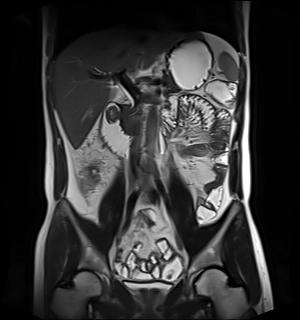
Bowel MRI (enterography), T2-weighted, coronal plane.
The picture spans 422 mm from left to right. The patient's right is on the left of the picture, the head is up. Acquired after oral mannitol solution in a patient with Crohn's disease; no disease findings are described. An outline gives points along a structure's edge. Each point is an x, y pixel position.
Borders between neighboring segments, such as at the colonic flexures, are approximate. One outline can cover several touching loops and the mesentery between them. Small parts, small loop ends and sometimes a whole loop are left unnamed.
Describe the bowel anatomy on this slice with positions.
Seen on this image: the stomach on both sides of the midline, the duodenum on both sides of the midline, the jejunum/ileum on both sides of the midline, the cecum on the patient's right, the ascending colon on the patient's right, the transverse colon on the patient's left and the sigmoid colon.
The stomach lies in 2 separate regions: outline 112,104 117,106 119,112 117,120 114,123 108,121 105,116 107,108; outline 193,38 203,39 209,45 213,53 214,62 208,78 199,88 190,91 181,90 174,83 166,67 165,57 180,41.
Duodenum, 2 separate parts: outline 110,101 124,104 120,112 116,104 110,104 104,112 104,116 107,121 112,124 116,123 118,118 119,118 122,127 127,133 132,136 133,138 131,142 129,154 125,158 118,157 115,154 112,153 103,144 99,135 98,129 100,118 105,106; outline 167,100 168,100 173,109 173,114 167,129 167,133 164,136 159,130 161,124 159,109.
Jejunum/ileum, 2 separate parts: outline 138,241 142,243 141,248 137,252 139,257 146,259 151,252 156,252 158,254 161,265 159,278 137,280 125,278 115,271 113,261 117,251 120,249 122,250 120,257 122,261 124,261 135,242; outline 181,94 197,94 208,100 216,108 226,109 231,116 227,144 228,164 221,186 223,191 218,208 212,206 208,202 204,202 203,199 207,196 203,188 204,185 215,178 215,173 212,169 212,153 208,151 202,156 188,155 183,157 178,152 178,148 180,146 208,143 211,139 209,134 197,126 185,126 176,128 169,136 167,136 168,129 174,114 174,109 168,99 171,95.
The cecum is seen at outline 80,172 89,176 92,179 96,178 99,181 98,185 90,190 85,195 82,193 79,183 76,178.
The ascending colon is seen at outline 90,164 95,164 98,167 99,179 96,177 92,178 89,175 81,172 85,167.
The transverse colon lies at outline 214,79 220,79 237,84 237,93 234,98 233,105 230,108 218,104 204,91 204,86.
The sigmoid colon appears in 3 parts: outline 139,209 151,209 156,212 156,220 151,227 146,225 139,213; outline 162,237 167,239 174,250 183,259 183,271 175,281 168,281 160,277 161,266 164,262 161,259 161,253 155,241; outline 199,206 203,207 211,217 213,217 216,214 213,207 217,209 216,215 209,222 202,224 198,223 195,211 196,207.